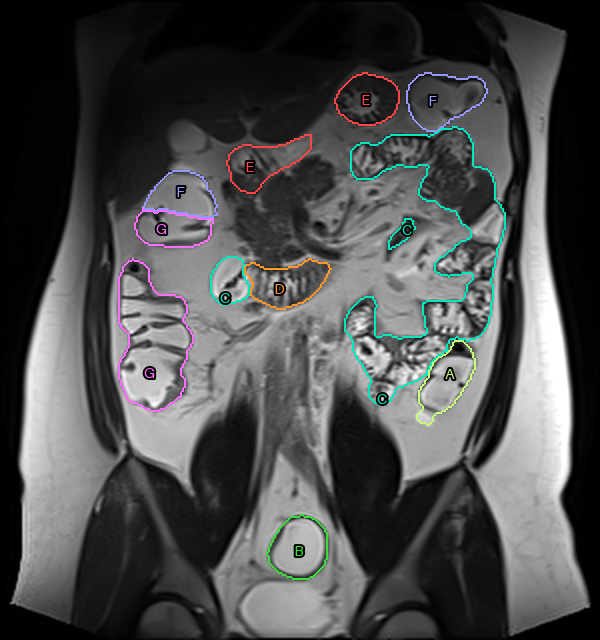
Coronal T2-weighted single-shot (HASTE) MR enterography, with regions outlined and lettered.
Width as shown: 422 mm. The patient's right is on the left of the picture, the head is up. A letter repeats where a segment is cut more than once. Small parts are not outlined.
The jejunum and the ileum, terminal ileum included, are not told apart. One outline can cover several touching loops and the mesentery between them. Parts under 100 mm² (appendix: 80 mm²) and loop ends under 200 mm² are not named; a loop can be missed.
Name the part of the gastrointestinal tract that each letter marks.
A: descending colon
B: sigmoid colon
C: small intestine
D: duodenum
E: stomach
F: transverse colon
G: ascending colon